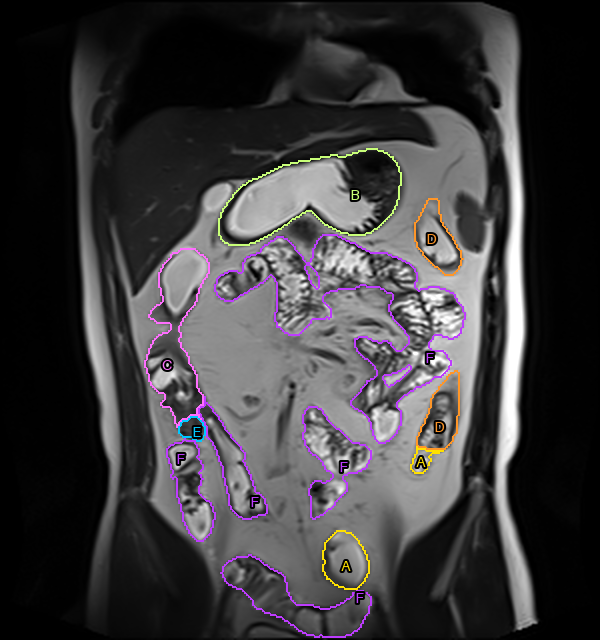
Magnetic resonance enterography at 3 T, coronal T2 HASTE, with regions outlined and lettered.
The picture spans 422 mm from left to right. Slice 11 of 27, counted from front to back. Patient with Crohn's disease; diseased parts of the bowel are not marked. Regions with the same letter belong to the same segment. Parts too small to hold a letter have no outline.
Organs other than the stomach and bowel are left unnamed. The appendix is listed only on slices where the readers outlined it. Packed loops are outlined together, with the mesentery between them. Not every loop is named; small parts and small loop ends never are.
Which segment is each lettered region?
A: sigmoid colon
B: stomach
C: ascending colon
D: descending colon
E: cecum
F: small intestine (jejunum and ileum)